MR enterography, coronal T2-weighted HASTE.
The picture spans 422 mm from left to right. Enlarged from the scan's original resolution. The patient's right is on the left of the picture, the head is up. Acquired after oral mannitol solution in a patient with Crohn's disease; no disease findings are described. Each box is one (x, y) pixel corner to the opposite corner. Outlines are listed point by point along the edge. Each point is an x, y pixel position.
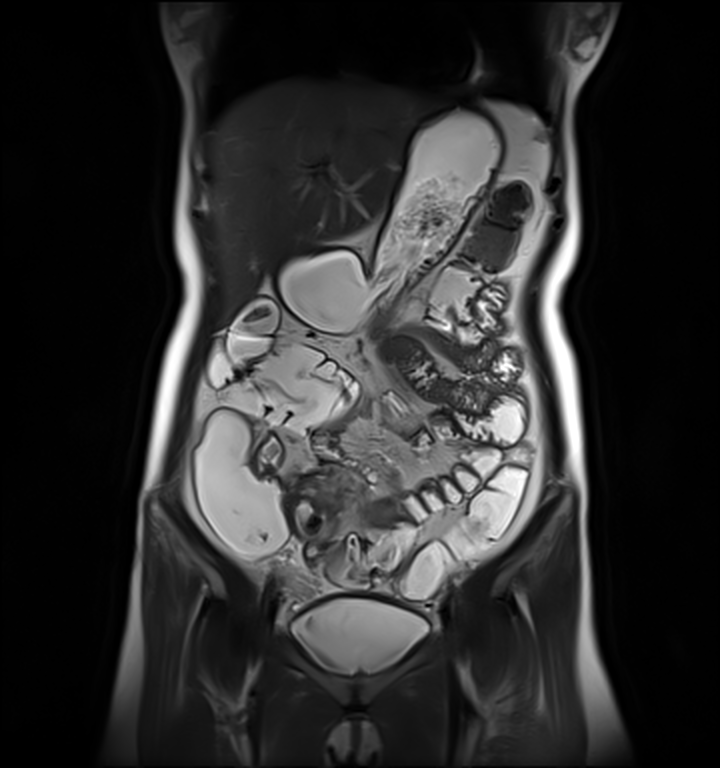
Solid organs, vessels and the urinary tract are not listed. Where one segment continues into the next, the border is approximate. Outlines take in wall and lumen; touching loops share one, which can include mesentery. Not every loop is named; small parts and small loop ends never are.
The stomach is seen at outline 458,104 487,110 505,136 503,165 459,241 411,286 391,315 376,319 349,337 308,331 280,305 272,287 274,268 290,254 320,246 349,246 369,262 392,188 402,171 410,134 422,122.
Small intestine: outline 486,280 509,284 507,333 501,343 517,346 523,354 527,429 505,452 503,463 459,507 432,513 423,522 421,533 401,565 379,585 371,589 340,589 324,579 321,567 312,569 304,563 302,552 308,546 290,527 286,490 279,479 264,479 252,471 254,450 266,432 273,430 283,442 283,473 290,468 311,470 314,460 308,442 314,437 312,432 347,416 360,390 360,410 386,390 395,390 413,408 407,423 412,428 427,426 428,414 438,404 422,399 397,367 380,359 370,332 378,324 390,328 413,326 421,336 426,333 422,324 427,324 434,330 455,334 471,346 478,339 476,330 468,327 472,302, minus the area inside outline 374,416 403,438 420,458 427,456 436,442 461,445 447,473 424,477 417,484 419,489 382,497 369,509 364,507 359,517 369,527 363,532 363,541 355,529 343,537 330,539 346,523 346,512 350,507 350,470 359,474 370,488 375,488 382,479 379,469 362,463 342,447 346,432 358,418 367,420.
The cecum occupies box (190, 472) to (289, 561).
The ascending colon is seen at box (190, 398) to (255, 477).
The transverse colon lies in 2 separate regions: outline 256,294 267,294 277,302 281,310 277,339 282,344 303,342 315,346 359,382 361,389 351,411 314,429 307,437 292,437 281,427 252,419 226,403 206,379 214,340 228,327 236,310; outline 508,180 523,180 531,188 533,205 513,261 503,271 488,275 471,302 467,327 475,330 477,339 468,345 455,333 422,323 428,307 426,298 440,268 456,257 490,190.
The descending colon occupies outline 522,444 531,444 535,448 531,471 523,463 512,465 506,459 508,450.
The sigmoid colon is seen at outline 504,462 512,466 523,464 531,472 523,503 505,535 475,561 448,577 433,601 416,603 400,597 394,582 412,554 424,542 443,534 464,511 468,498.